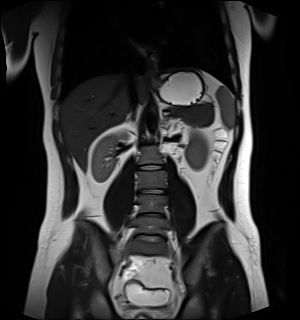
MR enterography, coronal T2-weighted HASTE.
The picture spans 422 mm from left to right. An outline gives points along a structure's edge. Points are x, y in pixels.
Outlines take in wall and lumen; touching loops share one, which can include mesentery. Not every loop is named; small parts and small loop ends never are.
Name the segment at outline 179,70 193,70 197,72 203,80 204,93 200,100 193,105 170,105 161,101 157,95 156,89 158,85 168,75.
Stomach.
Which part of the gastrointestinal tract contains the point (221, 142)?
Descending colon.
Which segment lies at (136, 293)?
Sigmoid colon.
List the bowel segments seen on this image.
Seen on this image: the stomach, the descending colon to the left of the midline and the sigmoid colon on both sides of the midline.